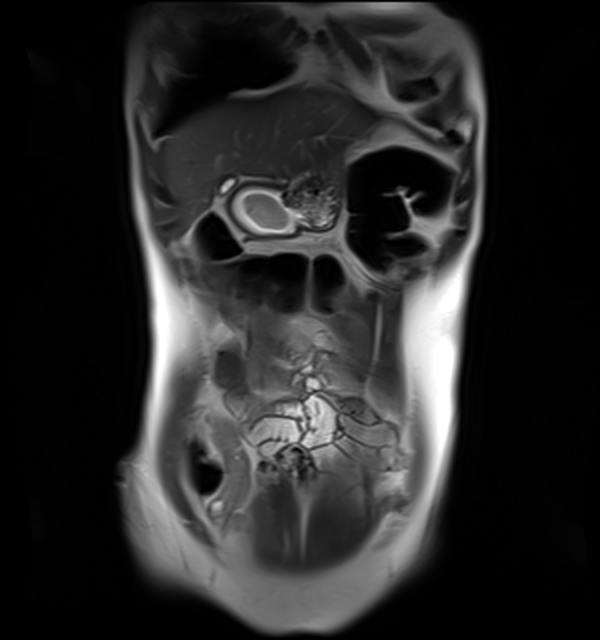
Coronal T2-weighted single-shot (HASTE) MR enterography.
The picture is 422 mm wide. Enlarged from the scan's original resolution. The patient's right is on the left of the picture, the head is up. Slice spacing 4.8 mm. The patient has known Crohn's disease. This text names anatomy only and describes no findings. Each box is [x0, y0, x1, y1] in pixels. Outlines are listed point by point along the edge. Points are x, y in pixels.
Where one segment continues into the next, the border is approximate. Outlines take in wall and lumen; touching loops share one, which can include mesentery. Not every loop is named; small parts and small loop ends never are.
The stomach is seen at box [224, 152, 345, 241].
The small intestine (jejunum and ileum) is seen at outline 318,332 325,332 335,342 331,348 333,353 319,375 325,376 329,385 338,392 359,394 380,422 387,422 399,432 401,443 395,449 360,443 349,459 338,461 327,473 316,471 313,483 305,487 298,485 287,471 260,471 251,478 247,495 237,505 221,517 210,517 208,504 224,485 224,454 218,453 212,445 214,432 208,425 208,416 219,412 234,417 222,401 222,392 212,377 214,354 226,340 235,338 245,360 246,388 268,400 299,398 306,384 282,383 278,372 285,372 288,362 276,357 272,350 274,346 287,346 296,354 307,356 312,351 310,340.
The cecum occupies box [184, 436, 221, 497].
The transverse colon appears in 2 parts: outline 208,212 215,212 231,228 244,252 271,254 278,250 297,250 308,258 329,252 341,260 345,285 337,294 341,302 339,311 323,317 314,315 304,299 301,311 297,315 288,315 274,311 269,305 254,307 239,297 210,289 202,279 202,262 194,251 192,239 194,226; outline 392,144 415,146 455,168 443,217 415,218 411,229 427,238 433,257 419,264 425,272 423,277 405,281 380,279 373,271 368,271 348,249 342,231 350,219 346,209 348,162 364,152, minus the area inside outline 400,190 403,190 403,195 405,196 406,198 409,198 412,194 417,194 417,195 416,195 415,197 411,200 411,203 409,204 409,209 408,209 408,206 406,205 406,202 402,199 402,196 398,193.